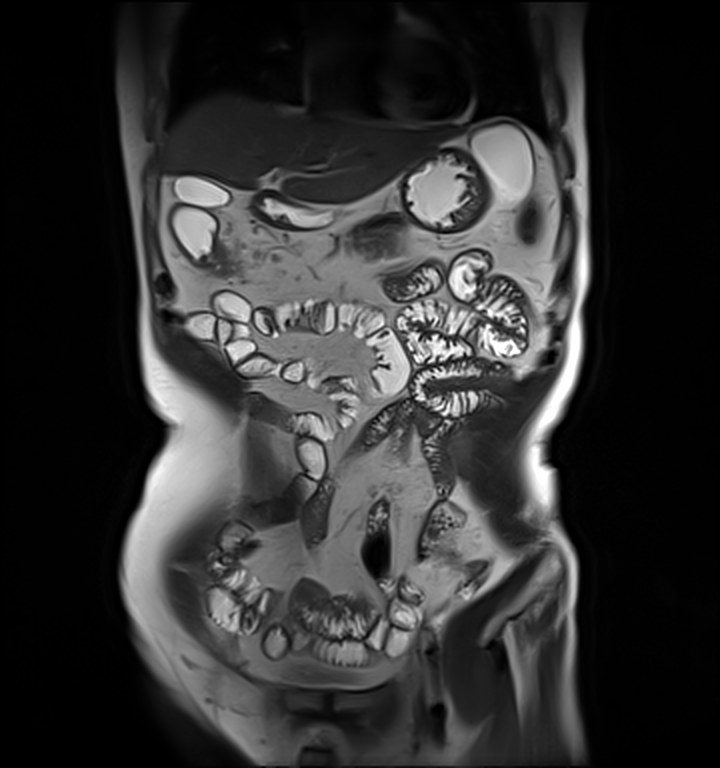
MR enterography, coronal T2-weighted HASTE.
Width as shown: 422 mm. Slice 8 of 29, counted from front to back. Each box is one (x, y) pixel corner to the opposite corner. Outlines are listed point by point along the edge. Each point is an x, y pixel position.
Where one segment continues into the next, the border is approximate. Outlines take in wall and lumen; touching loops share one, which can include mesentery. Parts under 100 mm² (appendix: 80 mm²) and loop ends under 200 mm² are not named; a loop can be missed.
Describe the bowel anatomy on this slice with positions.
Seen on this image: the stomach on both sides of the midline, the duodenum to the left of the midline, the small intestine (jejunum and ileum) on both sides of the midline, the transverse colon on both sides of the midline, the descending colon to the left of the midline and the sigmoid colon.
The stomach appears in 2 parts: box (250, 188) to (335, 231); box (400, 146) to (491, 233).
Duodenum: box (380, 260) to (445, 303).
The small intestine (jejunum and ileum) lies in 3 separate regions: outline 470,248 485,248 491,254 491,269 483,272 484,278 505,274 523,288 529,347 511,357 477,352 490,366 497,362 511,370 507,379 456,377 435,384 442,392 489,390 505,400 505,405 460,413 459,421 451,426 451,491 443,501 434,493 436,478 422,453 417,421 398,419 399,427 375,447 354,449 354,440 360,437 370,418 388,402 410,395 407,385 405,391 391,397 374,397 370,393 374,383 370,374 378,360 364,345 365,337 356,337 351,327 329,335 290,331 268,337 247,322 249,341 274,362 301,362 307,356 314,376 355,378 361,415 337,437 325,442 325,475 333,476 337,486 325,539 315,547 306,547 299,521 266,523 251,538 251,553 239,554 245,571 273,592 273,603 265,612 261,629 247,637 236,637 228,635 221,625 208,623 204,606 214,584 206,573 206,556 210,548 218,547 218,530 224,524 241,522 244,508 254,502 275,500 288,489 296,474 306,473 296,455 294,432 246,411 242,407 244,398 255,390 290,414 313,412 324,418 334,415 336,402 326,395 330,390 325,385 306,387 281,379 240,377 230,369 226,354 215,341 190,337 182,316 200,310 207,312 208,300 216,290 235,290 252,308 265,306 272,312 278,304 305,302 308,298 359,302 377,308 387,325 397,332 400,310 414,300 435,300 470,309 467,303 456,303 446,289 446,270 452,258; box (260, 576) to (423, 667); box (364, 494) to (391, 535).
The transverse colon lies in 2 separate regions: box (168, 202) to (239, 277); outline 496,120 519,124 533,140 535,179 527,199 515,213 494,211 484,168 466,145 466,134 474,126.
The descending colon occupies box (516, 196) to (541, 245).
Sigmoid colon, 2 separate parts: box (360, 528) to (393, 581); outline 436,500 449,500 465,514 465,523 446,533 439,545 461,552 468,560 493,560 491,577 471,597 456,593 456,582 467,571 455,565 451,569 424,567 416,561 416,530 428,504.